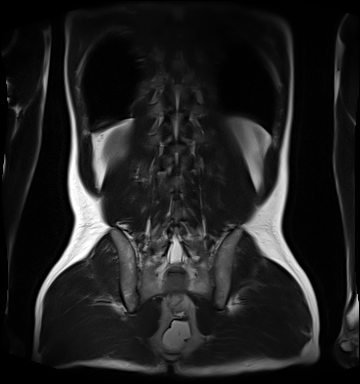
Bowel MRI (enterography), T2-weighted, coronal plane.
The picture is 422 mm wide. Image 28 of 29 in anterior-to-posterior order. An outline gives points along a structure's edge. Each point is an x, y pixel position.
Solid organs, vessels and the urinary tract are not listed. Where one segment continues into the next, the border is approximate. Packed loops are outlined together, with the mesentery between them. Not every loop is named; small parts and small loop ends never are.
The slice passes through the rectum.
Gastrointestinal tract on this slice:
- Rectum: outline (183, 312) (189, 318) (191, 336) (179, 351) (171, 352) (163, 346) (161, 335) (170, 321) (176, 316) (180, 316)